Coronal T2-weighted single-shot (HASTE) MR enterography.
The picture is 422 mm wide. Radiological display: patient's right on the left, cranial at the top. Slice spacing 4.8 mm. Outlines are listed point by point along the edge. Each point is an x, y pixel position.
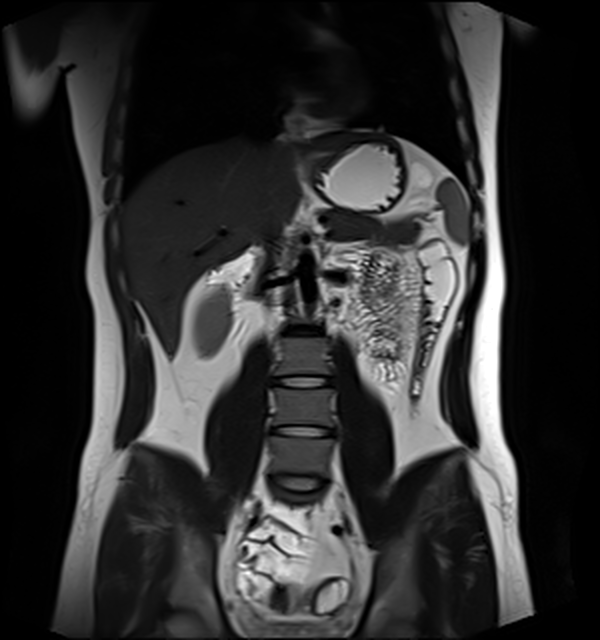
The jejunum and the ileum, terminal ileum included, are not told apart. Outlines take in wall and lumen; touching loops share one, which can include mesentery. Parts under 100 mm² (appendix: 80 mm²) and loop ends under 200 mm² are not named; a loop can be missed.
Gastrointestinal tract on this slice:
- Stomach: outline 386,138 401,146 407,168 405,191 389,211 346,211 326,203 314,191 310,176 316,168 358,142
- Duodenum: outline 248,248 257,254 257,261 253,273 239,288 237,315 245,318 249,327 236,345 232,339 234,322 230,319 230,288 225,285 208,285 206,280 212,270
- Small bowel: outline 276,508 301,516 309,543 305,546 307,553 297,558 301,568 299,575 291,581 276,581 267,592 265,605 262,605 246,601 236,593 236,546 250,528; outline 352,246 367,246 399,256 417,284 417,307 413,301 406,301 399,314 407,369 397,389 390,389 374,377 372,362 362,349 364,338 352,325 358,286 350,270 338,259 342,250
- Descending colon: outline 424,232 433,232 447,244 457,264 459,283 423,376 421,399 417,407 412,407 408,388 420,337 422,307 422,270 416,261 416,248; outline 412,164 425,166 433,176 431,185 423,192 425,199 421,205 410,203 414,193 410,181
- Sigmoid colon: outline 330,576 343,576 351,586 347,603 337,613 282,615 268,607 270,590 274,584 297,584 305,590 317,586